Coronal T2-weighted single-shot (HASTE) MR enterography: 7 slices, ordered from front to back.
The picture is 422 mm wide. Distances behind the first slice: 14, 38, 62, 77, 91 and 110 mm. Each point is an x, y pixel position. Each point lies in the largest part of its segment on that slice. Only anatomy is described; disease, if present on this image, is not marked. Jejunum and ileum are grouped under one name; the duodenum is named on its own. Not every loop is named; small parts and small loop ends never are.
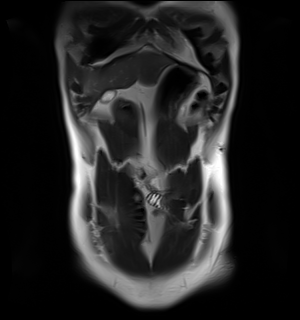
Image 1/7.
Stomach (177, 83), small bowel (137, 198), transverse colon (201, 97).
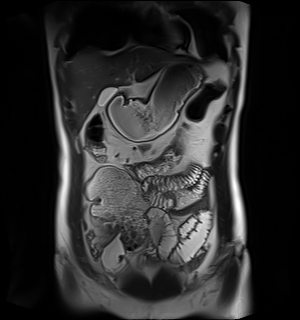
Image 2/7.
Stomach (138, 120), small bowel (204, 216), transverse colon (171, 155), sigmoid colon (199, 258).
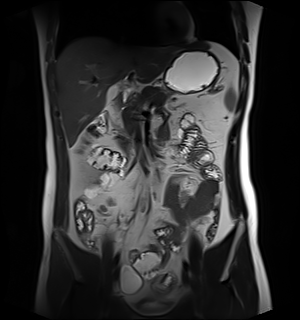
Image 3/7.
Stomach (192, 71), duodenum (121, 102), small bowel (207, 157), cecum (79, 225), ascending colon (98, 127), transverse colon (101, 158), descending colon (217, 208), sigmoid colon (162, 284).
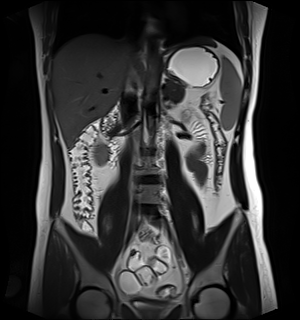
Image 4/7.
Stomach (197, 66), duodenum (110, 119), small bowel (141, 263), cecum (83, 224), ascending colon (83, 203), descending colon (220, 143), sigmoid colon (165, 292).
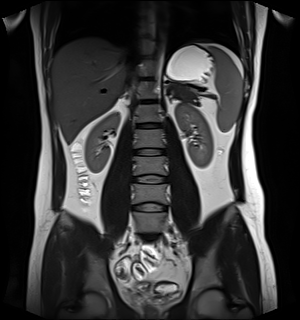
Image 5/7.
Stomach (191, 63), small bowel (154, 252), ascending colon (84, 192), sigmoid colon (163, 287), rectum (150, 312).
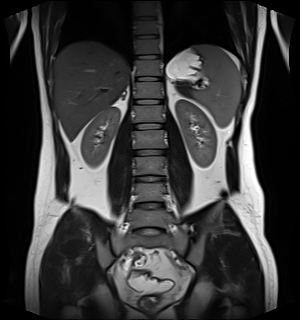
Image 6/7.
Stomach (187, 64), small bowel (127, 264), sigmoid colon (140, 280), rectum (148, 302).
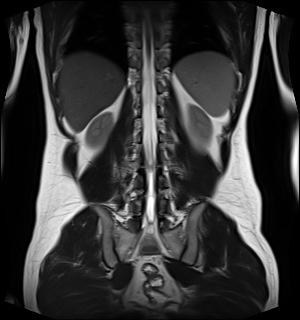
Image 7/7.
Sigmoid colon (146, 266), rectum (154, 281).
Summary: stomach (images 1, 2, 3, 4, 5 and 6); duodenum (images 3 and 4); small bowel (images 1, 2, 3, 4, 5 and 6); cecum (images 3 and 4); ascending colon (images 3, 4 and 5); transverse colon (images 1, 2 and 3); descending colon (images 3 and 4); sigmoid colon (images 2, 3, 4, 5, 6 and 7); rectum (images 5, 6 and 7).